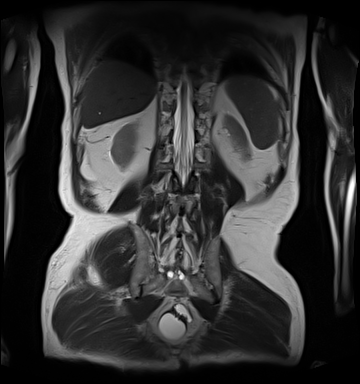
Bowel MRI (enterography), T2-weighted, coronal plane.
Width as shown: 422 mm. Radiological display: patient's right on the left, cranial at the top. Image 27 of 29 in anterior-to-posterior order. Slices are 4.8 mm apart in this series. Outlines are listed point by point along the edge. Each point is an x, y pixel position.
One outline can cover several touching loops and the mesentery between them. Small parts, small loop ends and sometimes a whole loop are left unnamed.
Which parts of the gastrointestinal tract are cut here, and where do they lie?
This slice shows the sigmoid colon and the rectum.
The sigmoid colon is seen at outline 175,303 182,303 188,308 189,311 192,313 191,322 189,322 184,316 171,309 171,307.
The rectum occupies outline 170,309 186,320 187,331 180,339 168,339 162,336 158,330 157,319 162,313.